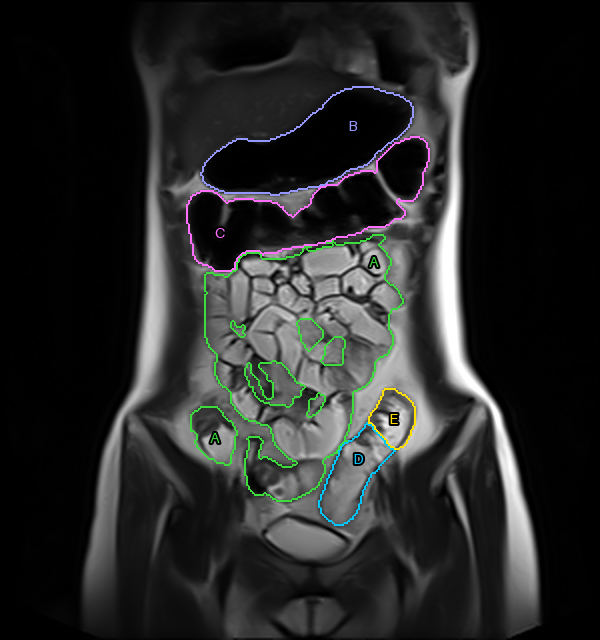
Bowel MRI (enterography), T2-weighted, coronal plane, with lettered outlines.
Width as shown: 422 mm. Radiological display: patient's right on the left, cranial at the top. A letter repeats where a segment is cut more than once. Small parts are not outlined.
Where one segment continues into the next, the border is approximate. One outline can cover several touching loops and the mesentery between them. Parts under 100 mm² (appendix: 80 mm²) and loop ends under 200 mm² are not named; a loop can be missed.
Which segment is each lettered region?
A: small intestine
B: stomach
C: transverse colon
D: sigmoid colon
E: descending colon